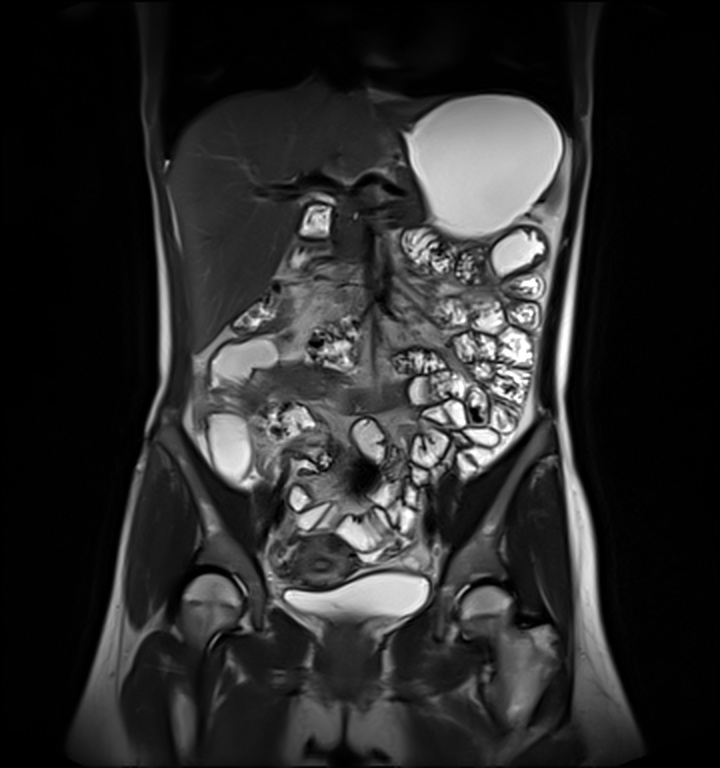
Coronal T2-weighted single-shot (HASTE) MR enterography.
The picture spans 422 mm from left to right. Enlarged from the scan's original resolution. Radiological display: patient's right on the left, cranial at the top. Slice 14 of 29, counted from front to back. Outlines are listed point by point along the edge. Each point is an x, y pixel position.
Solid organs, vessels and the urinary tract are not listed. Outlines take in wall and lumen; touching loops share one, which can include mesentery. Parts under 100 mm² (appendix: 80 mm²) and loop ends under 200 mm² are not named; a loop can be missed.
Gastrointestinal tract on this slice:
- Stomach: outline 296,228 323,240 309,244 311,261 305,271 292,271 288,267 288,254 300,241; outline 468,92 525,94 555,116 565,136 561,167 543,201 511,227 479,241 450,239 426,225 426,206 406,163 400,139 400,132 424,110 444,98
- Duodenum: outline 312,200 327,202 335,208 333,231 327,239 298,229 300,212; outline 406,226 427,226 433,234 413,259 404,257 398,249 398,234
- Jejunum/ileum: outline 344,320 353,322 359,332 355,367 348,371 335,359 324,359 317,365 349,374 347,385 353,389 312,399 289,385 280,385 279,395 305,404 315,416 317,425 295,439 268,439 258,427 258,418 242,411 242,390 265,380 272,368 277,368 284,360 299,362 316,326 330,322 339,324; outline 432,230 450,240 485,244 489,271 498,280 530,270 543,278 541,319 533,334 535,365 517,427 499,442 495,457 467,479 446,469 425,490 411,543 366,563 331,533 296,527 294,512 288,505 288,488 301,484 316,504 331,502 340,514 363,514 372,505 368,500 380,485 382,474 371,459 358,455 350,443 348,430 352,422 360,414 367,414 381,424 390,442 403,446 402,440 416,429 416,410 410,406 431,408 441,404 448,394 461,396 468,389 468,382 458,373 464,371 464,366 446,351 448,338 458,328 438,323 438,286 431,277 418,275 408,261 434,237, excluding the area inside outline 474,288 485,290 487,295 475,301 464,301 462,292; outline 410,346 441,350 455,371 436,371 425,377 416,375 413,379 404,379 392,367 390,358 394,352
- Ascending colon: outline 274,284 287,286 287,295 293,302 295,335 282,341 279,335 240,337 232,333 230,320
- Transverse colon: outline 518,224 537,226 547,238 549,253 537,267 500,279 492,273 488,250 496,238
- Sigmoid colon: outline 264,334 277,338 277,359 283,361 277,367 256,371 241,384 239,413 249,420 253,440 251,465 259,470 259,475 252,477 254,472 248,469 239,481 234,481 212,463 206,434 198,427 198,416 216,409 204,397 208,358 228,340 259,338; outline 330,442 339,446 342,458 363,456 379,468 381,481 367,501 356,503 344,495 335,465 321,473 308,473 306,469 276,475 272,471 272,464 280,452 305,452 310,458 315,458; outline 436,372 457,372 467,382 467,389 461,395 448,393 441,403 431,407 414,407 408,405 406,399 399,407 371,413 346,413 330,399 340,392 413,380 416,376 425,378